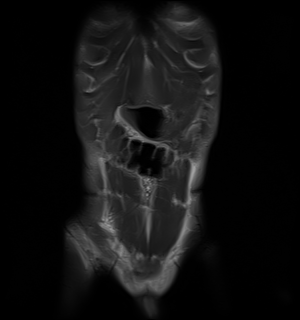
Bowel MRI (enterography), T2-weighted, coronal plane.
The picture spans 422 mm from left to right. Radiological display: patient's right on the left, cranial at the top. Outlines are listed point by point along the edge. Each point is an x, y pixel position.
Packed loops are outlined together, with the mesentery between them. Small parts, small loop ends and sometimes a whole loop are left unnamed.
{"stomach": "outline 188,72 193,72 200,78 203,87 203,97 189,123 172,137 161,140 149,139 140,134 121,115 120,110 122,107 135,106 139,104 153,104 164,112 165,119 169,121 171,116 168,113 168,109 180,96 183,87 183,77", "small intestine": "outline 115,196 119,199 120,202 120,208 117,212 118,219 116,222 116,226 109,224 106,220 112,204 111,202 113,197; outline 113,170 120,171 124,175 136,181 137,185 141,190 139,198 114,193 108,187 109,173; outline 148,177 154,180 154,187 149,197 148,203 145,203 143,202 144,188 142,184 142,180; outline 157,187 165,188 169,192 170,196 166,198 160,205 155,206 155,189", "transverse colon": "outline 116,125 120,125 124,129 121,137 126,137 129,142 132,139 138,139 142,142 152,143 157,147 163,147 167,150 172,151 174,157 172,163 168,167 169,171 159,178 146,176 139,174 136,169 129,169 125,164 119,162 108,150 108,142"}